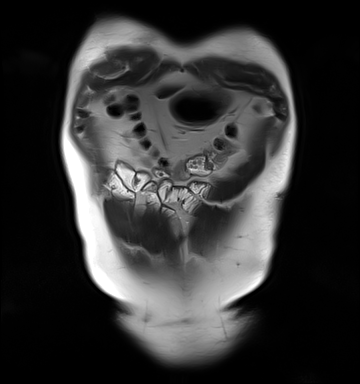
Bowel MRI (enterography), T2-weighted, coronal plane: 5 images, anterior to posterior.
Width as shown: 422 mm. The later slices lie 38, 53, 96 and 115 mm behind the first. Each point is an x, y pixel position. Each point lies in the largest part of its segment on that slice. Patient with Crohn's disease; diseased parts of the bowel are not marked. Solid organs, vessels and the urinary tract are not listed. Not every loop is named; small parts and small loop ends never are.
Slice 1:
Stomach (190, 108), small intestine (122, 175), transverse colon (201, 165).
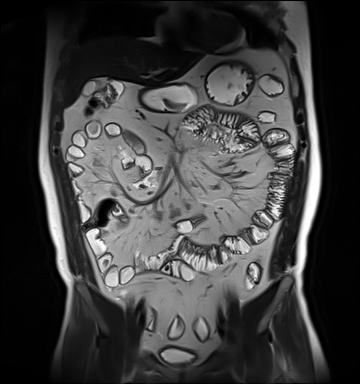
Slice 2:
Stomach (229, 83), small intestine (103, 247), transverse colon (103, 98), sigmoid colon (254, 270).
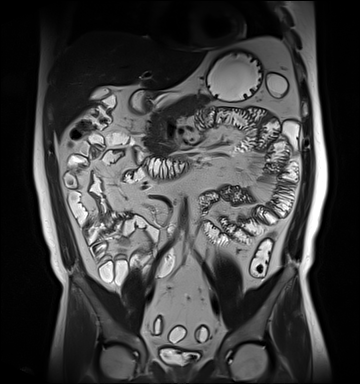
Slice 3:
Stomach (235, 76), duodenum (161, 169), small intestine (272, 220), cecum (94, 221), ascending colon (76, 134), transverse colon (99, 116), descending colon (290, 128), sigmoid colon (258, 267).
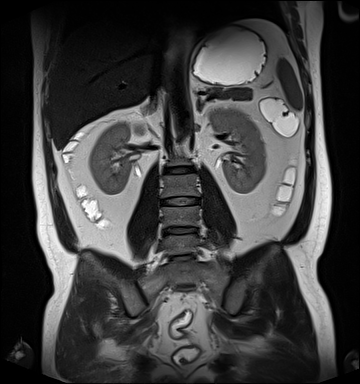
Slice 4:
Stomach (235, 55), ascending colon (90, 206), descending colon (285, 122), sigmoid colon (187, 315), rectum (184, 355).
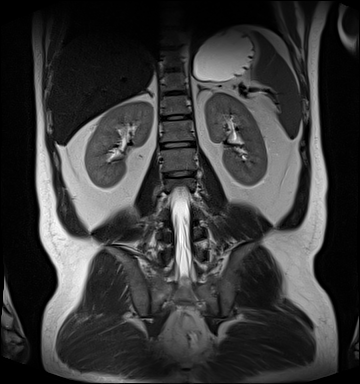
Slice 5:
Stomach (227, 55), rectum (193, 337).
Course from stomach to rectum: stomach (slices 1, 2, 3, 4 and 5); duodenum (slice 3); small intestine (slices 1, 2 and 3); cecum (slice 3); ascending colon (slices 3 and 4); transverse colon (slices 1, 2 and 3); descending colon (slices 3 and 4); sigmoid colon (slices 2, 3 and 4); rectum (slices 4 and 5).